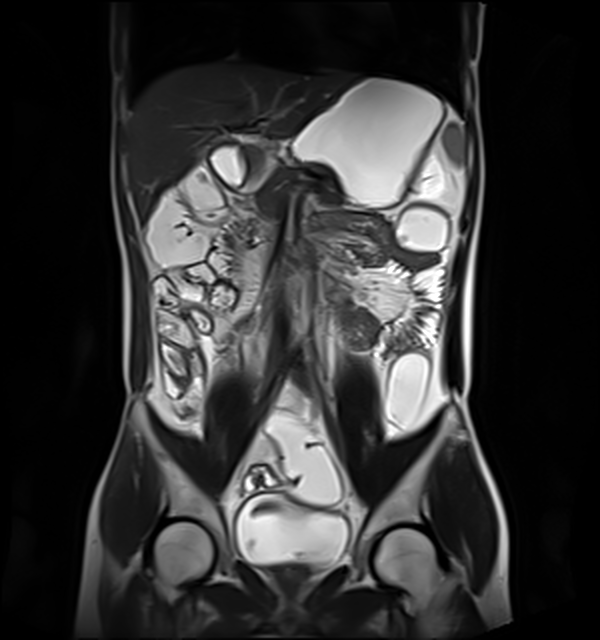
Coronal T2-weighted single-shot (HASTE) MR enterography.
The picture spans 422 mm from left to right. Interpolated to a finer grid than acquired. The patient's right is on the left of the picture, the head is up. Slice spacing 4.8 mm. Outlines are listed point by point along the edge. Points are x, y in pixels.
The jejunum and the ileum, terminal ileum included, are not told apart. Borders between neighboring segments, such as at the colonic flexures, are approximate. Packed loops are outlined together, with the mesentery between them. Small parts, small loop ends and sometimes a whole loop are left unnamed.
The slice passes through the stomach on both sides of the midline, the duodenum, the small bowel on both sides of the midline, the cecum to the right of the midline, the ascending colon to the right of the midline, the transverse colon to the right of the midline, the descending colon to the left of the midline and the sigmoid colon.
The stomach appears in 2 parts: outline (226, 140) (243, 144) (249, 154) (247, 181) (235, 191) (228, 189) (206, 163) (208, 150); outline (370, 74) (397, 76) (427, 86) (443, 98) (447, 111) (429, 151) (421, 160) (419, 173) (407, 197) (391, 209) (360, 211) (346, 205) (331, 169) (319, 163) (298, 163) (288, 155) (288, 142) (296, 130) (312, 114) (327, 106) (338, 92) (354, 80).
The duodenum lies in 2 separate regions: outline (248, 144) (257, 146) (265, 154) (265, 165) (259, 179) (244, 189) (250, 175) (250, 154) (246, 151); outline (306, 240) (311, 242) (311, 255) (307, 259) (302, 261) (286, 257) (286, 250) (290, 246).
The small bowel appears in 3 parts: outline (232, 218) (257, 218) (265, 232) (265, 241) (241, 256) (241, 271) (235, 276) (235, 283) (241, 290) (237, 307) (229, 313) (211, 312) (215, 324) (213, 337) (218, 342) (227, 342) (229, 347) (207, 370) (205, 387) (195, 408) (195, 421) (182, 421) (174, 413) (170, 398) (177, 400) (188, 389) (190, 368) (186, 354) (196, 345) (196, 332) (185, 311) (156, 307) (150, 284) (158, 274) (205, 260) (214, 234); outline (256, 462) (269, 464) (283, 479) (275, 489) (242, 495) (242, 478) (246, 470); outline (320, 210) (379, 212) (393, 222) (393, 239) (402, 250) (437, 252) (447, 260) (441, 327) (437, 343) (429, 351) (406, 349) (380, 365) (367, 353) (350, 353) (336, 343) (338, 316) (336, 308) (328, 303) (328, 294) (332, 290) (347, 290) (356, 304) (369, 308) (380, 320) (397, 316) (408, 305) (410, 292) (403, 283) (394, 283) (385, 273) (361, 267) (354, 269) (336, 261) (330, 253) (334, 244) (360, 238) (345, 231) (324, 229) (314, 213).
The cecum occupies outline (158, 350) (176, 374) (189, 376) (185, 393) (177, 399) (162, 385).
The ascending colon lies in 2 separate regions: outline (158, 308) (181, 310) (189, 318) (195, 334) (195, 345) (189, 351) (183, 352) (187, 358) (189, 375) (176, 373) (158, 349) (154, 327) (154, 314); outline (198, 164) (203, 164) (213, 174) (227, 194) (231, 211) (221, 223) (204, 223) (188, 215) (176, 197) (174, 184).
The transverse colon is seen at outline (170, 186) (173, 186) (175, 197) (188, 216) (204, 224) (219, 225) (211, 236) (211, 247) (205, 259) (183, 267) (160, 269) (152, 263) (144, 245) (144, 228) (158, 196).
Descending colon, 2 separate parts: outline (408, 350) (429, 352) (431, 377) (415, 421) (405, 431) (390, 433) (384, 415) (388, 368); outline (430, 154) (441, 158) (445, 171) (455, 178) (457, 184) (451, 235) (447, 247) (441, 251) (410, 251) (396, 243) (394, 220) (414, 197) (412, 186) (420, 177) (422, 164).
The sigmoid colon is seen at outline (286, 380) (291, 382) (291, 411) (301, 418) (302, 402) (311, 402) (311, 431) (315, 439) (327, 448) (343, 478) (343, 501) (331, 509) (318, 511) (296, 505) (278, 491) (284, 478) (276, 463) (276, 444) (264, 431) (264, 426) (274, 413) (278, 394).